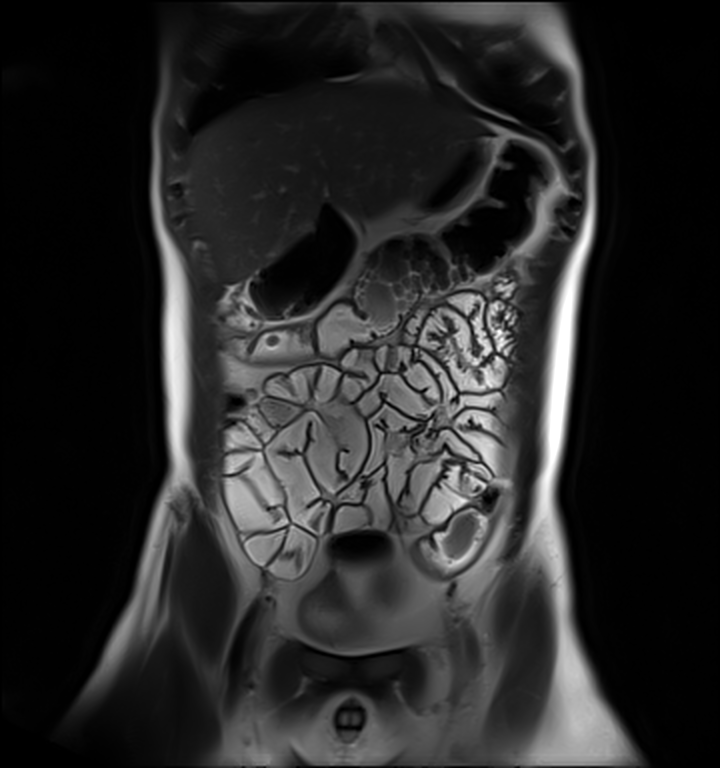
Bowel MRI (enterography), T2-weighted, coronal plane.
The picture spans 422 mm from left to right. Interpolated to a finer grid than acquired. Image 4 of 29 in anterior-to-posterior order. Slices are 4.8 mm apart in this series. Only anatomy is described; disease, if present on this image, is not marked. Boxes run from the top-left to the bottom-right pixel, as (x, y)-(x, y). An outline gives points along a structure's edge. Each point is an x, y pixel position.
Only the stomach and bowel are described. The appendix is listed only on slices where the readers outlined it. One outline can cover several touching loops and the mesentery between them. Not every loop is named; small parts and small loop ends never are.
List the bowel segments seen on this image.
Seen on this image: the stomach on the left side, the small intestine on both sides, the ascending colon on the right side, the transverse colon on both sides, the descending colon on the left side and the sigmoid colon.
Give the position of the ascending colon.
Box (224, 392)-(247, 413).
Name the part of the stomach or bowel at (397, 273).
Transverse colon.
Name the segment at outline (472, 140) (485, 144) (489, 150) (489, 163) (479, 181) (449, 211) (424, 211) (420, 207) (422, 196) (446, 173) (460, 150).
Stomach.
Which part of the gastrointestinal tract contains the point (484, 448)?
Small intestine.
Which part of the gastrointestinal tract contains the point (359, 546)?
Sigmoid colon.